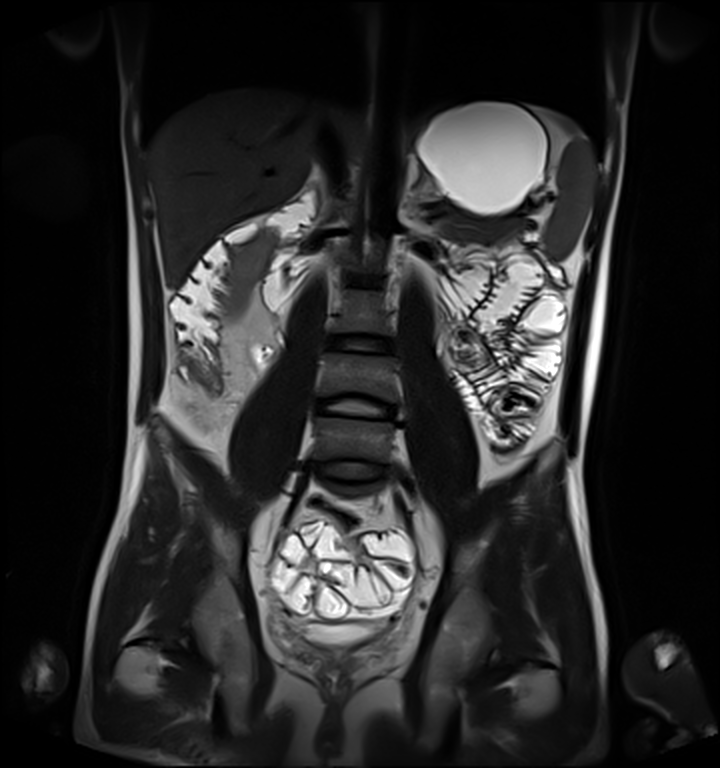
Coronal T2-weighted single-shot (HASTE) MR enterography.
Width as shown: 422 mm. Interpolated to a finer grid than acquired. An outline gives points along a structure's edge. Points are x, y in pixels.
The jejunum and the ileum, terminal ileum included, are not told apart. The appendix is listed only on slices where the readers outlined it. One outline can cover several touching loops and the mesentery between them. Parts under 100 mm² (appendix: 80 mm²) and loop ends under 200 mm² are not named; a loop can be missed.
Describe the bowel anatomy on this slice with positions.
The slice passes through the stomach to the left of the midline, the duodenum, the small bowel on both sides of the midline, the ascending colon to the right of the midline, the descending colon to the left of the midline, the sigmoid colon and the rectum.
The stomach is seen at outline (474, 98) (519, 102) (545, 124) (549, 134) (545, 185) (507, 217) (480, 219) (456, 209) (436, 191) (414, 153) (414, 138) (430, 116).
The duodenum is seen at outline (308, 186) (319, 190) (319, 213) (301, 242) (301, 251) (311, 260) (311, 269) (289, 311) (276, 317) (260, 299) (262, 276) (280, 245) (278, 234) (264, 225) (264, 218).
The small bowel appears in 2 parts: outline (318, 518) (333, 524) (343, 534) (345, 545) (356, 554) (360, 553) (356, 545) (360, 532) (399, 528) (409, 534) (417, 548) (417, 569) (409, 597) (399, 609) (371, 619) (344, 617) (326, 621) (296, 615) (282, 605) (268, 579) (276, 542), minus the area inside outline (310, 560) (313, 560) (313, 563) (315, 564) (315, 571) (313, 573) (311, 571) (306, 571) (306, 566); outline (450, 244) (483, 248) (494, 254) (521, 248) (541, 264) (547, 285) (565, 302) (561, 369) (543, 396) (533, 435) (513, 445) (510, 430) (501, 423) (485, 435) (482, 433) (480, 418) (468, 411) (450, 377) (450, 360) (444, 349) (446, 324) (438, 299) (438, 268).
The ascending colon lies at outline (252, 222) (257, 231) (247, 241) (229, 246) (229, 267) (219, 314) (219, 359) (223, 366) (225, 395) (219, 401) (212, 401) (199, 387) (184, 383) (176, 375) (178, 356) (174, 328) (168, 317) (168, 300) (214, 240).
The descending colon lies in 2 separate regions: outline (500, 424) (509, 430) (512, 446) (527, 440) (519, 451) (509, 455) (494, 455) (490, 451) (486, 434); outline (538, 244) (542, 254) (553, 258) (565, 270) (569, 282) (565, 297) (550, 285) (544, 266) (534, 257) (532, 250).
The sigmoid colon occupies outline (314, 492) (319, 492) (344, 508) (361, 514) (361, 527) (344, 535) (338, 529) (340, 522) (335, 513) (321, 507) (306, 509) (304, 502).
The rectum is seen at outline (328, 662) (339, 664) (351, 678) (349, 691) (341, 697) (332, 697) (318, 681) (318, 670).